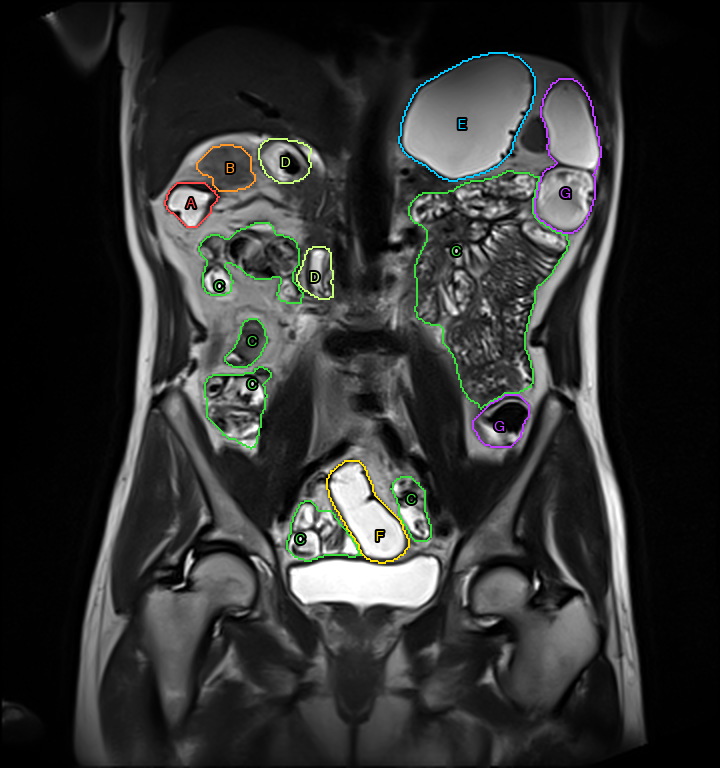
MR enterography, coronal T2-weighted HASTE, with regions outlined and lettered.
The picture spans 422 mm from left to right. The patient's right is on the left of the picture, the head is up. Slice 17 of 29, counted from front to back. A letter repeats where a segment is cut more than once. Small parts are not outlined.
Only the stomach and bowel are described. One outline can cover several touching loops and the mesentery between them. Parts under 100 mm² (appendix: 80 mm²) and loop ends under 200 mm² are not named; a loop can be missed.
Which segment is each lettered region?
A: transverse colon
B: ascending colon
C: small intestine
D: duodenum
E: stomach
F: sigmoid colon
G: descending colon